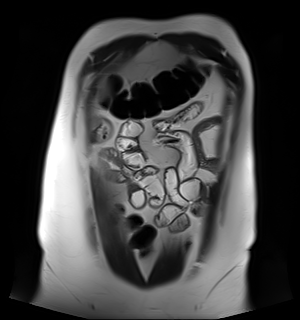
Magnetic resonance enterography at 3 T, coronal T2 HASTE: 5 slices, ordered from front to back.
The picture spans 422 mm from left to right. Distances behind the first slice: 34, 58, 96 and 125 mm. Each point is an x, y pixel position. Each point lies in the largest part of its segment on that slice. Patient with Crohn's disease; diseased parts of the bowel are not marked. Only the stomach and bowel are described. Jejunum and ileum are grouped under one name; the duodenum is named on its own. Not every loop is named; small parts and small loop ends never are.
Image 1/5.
Small bowel (125, 142), transverse colon (169, 89), sigmoid colon (142, 239).
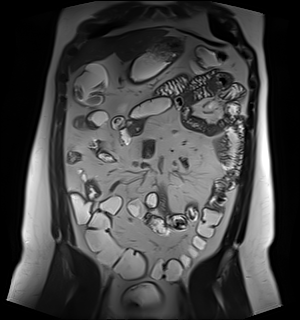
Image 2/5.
Stomach (157, 58), small bowel (234, 108), cecum (82, 208), transverse colon (88, 91), descending colon (211, 218), sigmoid colon (130, 264).
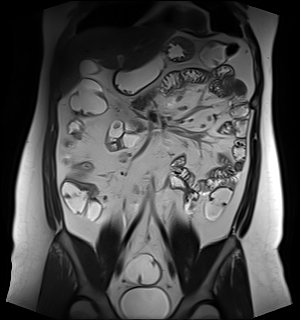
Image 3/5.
Stomach (129, 82), small bowel (177, 180), cecum (80, 204), ascending colon (69, 186), transverse colon (88, 100), descending colon (220, 197), sigmoid colon (143, 269).
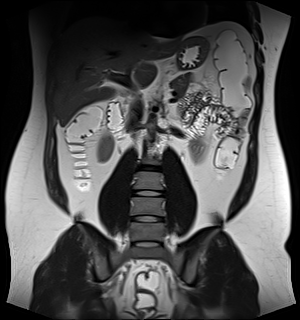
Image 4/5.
Stomach (192, 52), duodenum (115, 123), small bowel (197, 123), ascending colon (86, 123), transverse colon (227, 37), descending colon (232, 68), sigmoid colon (153, 277), rectum (145, 303).
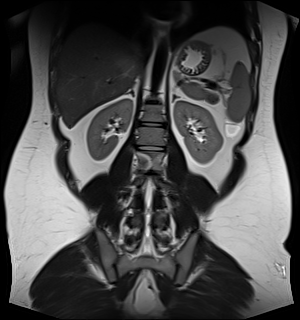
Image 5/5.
Stomach (195, 58), descending colon (231, 129), rectum (144, 299).
Summary: stomach on images 2, 3, 4 and 5; duodenum on image 4; small bowel on images 1, 2, 3 and 4; cecum on images 2 and 3; ascending colon on images 3 and 4; transverse colon on images 1, 2, 3 and 4; descending colon on images 2, 3, 4 and 5; sigmoid colon on images 1, 2, 3 and 4; rectum on images 4 and 5.